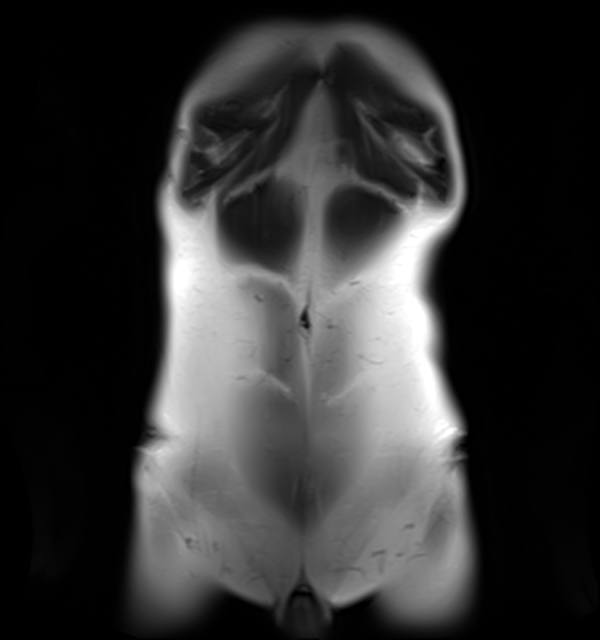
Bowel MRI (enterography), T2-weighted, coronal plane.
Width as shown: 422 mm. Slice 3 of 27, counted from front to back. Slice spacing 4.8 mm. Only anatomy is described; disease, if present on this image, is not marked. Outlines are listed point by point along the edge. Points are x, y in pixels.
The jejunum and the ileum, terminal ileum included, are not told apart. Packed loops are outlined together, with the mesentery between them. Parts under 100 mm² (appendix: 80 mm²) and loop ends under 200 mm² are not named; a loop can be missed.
This image shows no part of the stomach, small intestine, colon or rectum.